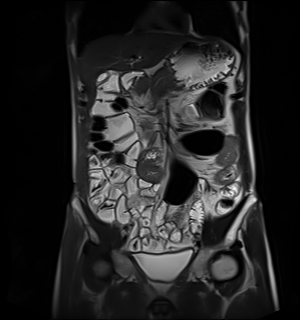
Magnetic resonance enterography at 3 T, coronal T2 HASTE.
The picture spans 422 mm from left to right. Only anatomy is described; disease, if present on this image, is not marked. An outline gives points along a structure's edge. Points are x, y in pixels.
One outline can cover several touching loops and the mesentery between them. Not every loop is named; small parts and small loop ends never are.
Seen on this image: the stomach on both sides of the midline, the small intestine on both sides of the midline, the ascending colon on the patient's right, the transverse colon on both sides of the midline and the sigmoid colon.
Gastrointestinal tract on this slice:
- Stomach: outline (130, 70) (142, 70) (147, 75) (143, 79) (140, 78) (136, 82) (134, 90) (138, 94) (144, 94) (147, 88) (150, 89) (152, 100) (157, 110) (156, 113) (150, 113) (142, 108) (135, 106) (131, 95) (121, 87) (120, 75); outline (194, 38) (214, 38) (229, 45) (234, 49) (235, 61) (230, 73) (223, 79) (216, 80) (205, 86) (188, 90) (176, 82) (170, 65) (167, 64) (166, 61) (170, 54)
- Small intestine: outline (151, 147) (155, 147) (160, 151) (161, 163) (159, 165) (164, 170) (165, 176) (161, 179) (155, 198) (152, 196) (141, 197) (141, 193) (137, 190) (125, 202) (125, 208) (129, 210) (134, 206) (142, 204) (145, 207) (151, 206) (153, 208) (149, 218) (149, 226) (151, 236) (154, 239) (159, 236) (156, 230) (156, 212) (158, 210) (157, 206) (160, 201) (162, 200) (168, 206) (165, 218) (170, 220) (180, 207) (187, 206) (190, 208) (192, 206) (192, 201) (199, 182) (199, 178) (201, 177) (203, 180) (207, 182) (206, 186) (209, 193) (207, 193) (200, 199) (204, 205) (204, 224) (201, 232) (196, 240) (189, 245) (183, 245) (179, 242) (177, 248) (172, 252) (130, 250) (128, 246) (130, 239) (129, 228) (115, 220) (112, 222) (105, 222) (101, 220) (96, 213) (97, 207) (91, 204) (89, 200) (89, 178) (87, 173) (89, 155) (87, 152) (90, 156) (95, 154) (98, 150) (102, 153) (119, 153) (122, 154) (126, 165) (134, 167) (139, 160) (141, 152) (144, 149) (149, 149), minus the area inside outline (113, 183) (125, 185) (127, 187) (127, 193) (124, 195) (124, 192) (120, 188) (116, 188) (114, 186) (112, 187) (111, 185) and outline (188, 211) (188, 223) (187, 225) (183, 228) (179, 227) (181, 219) (184, 215) (184, 213); outline (226, 136) (235, 136) (240, 142) (239, 145) (234, 147) (236, 156) (232, 162) (234, 164) (238, 163) (240, 166) (240, 171) (237, 175) (239, 180) (239, 192) (234, 197) (223, 196) (219, 192) (222, 184) (218, 183) (216, 180) (216, 175) (221, 168) (216, 163) (216, 157) (223, 148)
- Ascending colon: outline (93, 116) (100, 116) (105, 121) (105, 129) (101, 132) (113, 144) (113, 150) (111, 152) (102, 152) (98, 149) (91, 155) (88, 153) (87, 150) (93, 147) (89, 140) (89, 134) (91, 132) (89, 128) (93, 121); outline (118, 97) (124, 98) (127, 101) (127, 107) (122, 108) (120, 111) (116, 111) (111, 107) (112, 103) (117, 102) (115, 99)
- Transverse colon: outline (113, 73) (115, 73) (116, 74) (118, 74) (119, 75) (119, 77) (118, 78) (119, 79) (119, 84) (120, 85) (120, 94) (122, 96) (123, 96) (127, 100) (124, 97) (118, 96) (114, 99) (114, 100) (116, 102) (112, 102) (110, 104) (110, 107) (116, 112) (120, 112) (122, 110) (122, 109) (126, 109) (127, 108) (125, 110) (130, 114) (130, 115) (134, 122) (135, 130) (137, 132) (141, 141) (143, 143) (142, 147) (141, 148) (141, 151) (138, 155) (138, 159) (136, 161) (134, 166) (128, 165) (125, 163) (125, 158) (122, 153) (120, 153) (119, 152) (112, 152) (114, 150) (114, 144) (102, 132) (106, 129) (106, 126) (107, 125) (106, 121) (100, 115) (93, 115) (92, 114) (92, 107) (94, 104) (95, 100) (96, 99) (97, 86) (98, 85) (98, 84) (103, 82) (111, 74) (112, 74); outline (220, 80) (223, 80) (227, 84) (227, 90) (224, 97) (224, 117) (219, 121) (195, 120) (190, 118) (185, 112) (186, 105) (194, 102) (204, 87)
- Sigmoid colon: outline (173, 156) (181, 158) (195, 173) (196, 176) (199, 177) (192, 195) (182, 205) (168, 205) (162, 198) (162, 195) (165, 191) (165, 184) (169, 175) (170, 159); outline (207, 129) (219, 129) (225, 134) (222, 148) (216, 155) (199, 155) (183, 147) (178, 140) (180, 136) (186, 133); outline (207, 184) (208, 184) (214, 190) (216, 190) (216, 193) (215, 194) (213, 194) (212, 193) (210, 193) (209, 192); outline (223, 197) (233, 198) (233, 205) (223, 214) (215, 214) (213, 211) (213, 207) (215, 203)